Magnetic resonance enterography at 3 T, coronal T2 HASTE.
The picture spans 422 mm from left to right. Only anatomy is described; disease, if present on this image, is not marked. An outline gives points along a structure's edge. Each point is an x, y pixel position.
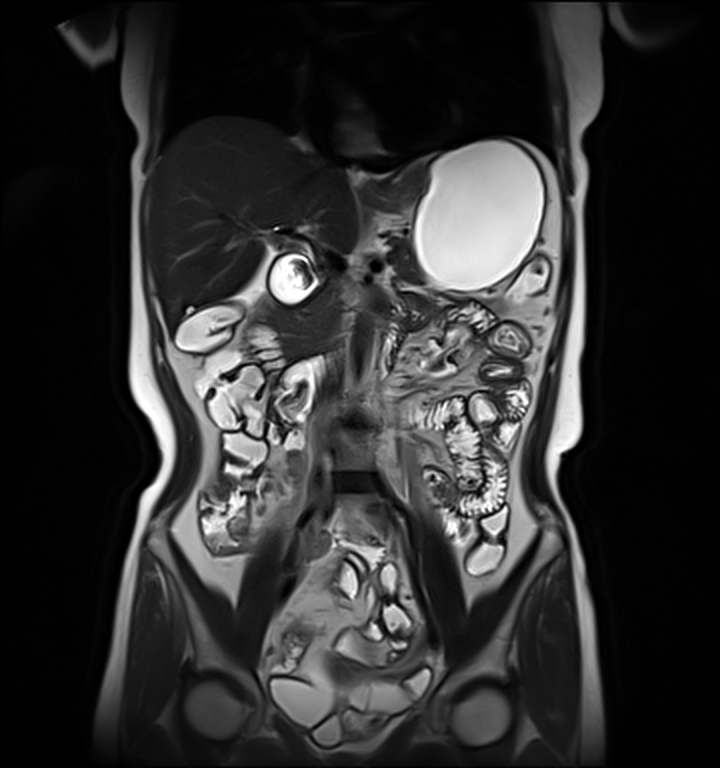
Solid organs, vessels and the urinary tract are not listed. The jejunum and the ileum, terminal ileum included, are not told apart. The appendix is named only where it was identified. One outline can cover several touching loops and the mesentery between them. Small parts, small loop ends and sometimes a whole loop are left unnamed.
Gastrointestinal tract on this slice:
- Stomach: outline 480,138 509,138 523,144 539,160 547,176 547,213 527,259 509,275 481,293 442,291 428,285 410,255 412,210 428,181 430,158 436,152 459,148
- Duodenum: outline 246,322 271,324 281,340 283,355 290,360 310,352 327,352 332,346 343,350 341,367 337,371 330,369 315,392 307,425 288,429 272,407 272,392 262,366 250,361 240,349; outline 284,250 299,250 307,254 323,284 315,299 299,307 276,305 264,289 266,266; outline 392,298 401,300 407,328 399,352 401,365 397,369 390,367 389,375 383,381 364,387 362,380 370,371 372,342 382,331 384,308
- Small intestine: outline 256,464 267,464 267,471 275,478 273,485 261,488 265,498 263,515 256,513 248,485; outline 284,630 291,630 296,636 309,634 311,645 291,673 279,675 307,678 326,694 356,680 403,680 422,664 431,664 433,668 431,685 369,741 320,747 299,723 286,719 268,697 268,666 276,663 276,656 282,651; outline 334,512 343,514 345,529 354,540 377,538 380,544 387,546 387,553 377,567 363,578 357,599 344,599 338,585 340,560 348,550 337,545 330,547 332,536 328,528; outline 368,582 372,588 377,588 379,615 385,626 385,639 391,648 389,661 393,665 385,669 356,665 336,655 332,649 342,630 368,621; outline 408,282 423,282 444,294 471,294 495,308 504,320 523,322 535,338 535,345 523,360 523,375 531,382 531,407 519,422 521,431 513,446 509,489 497,511 477,520 477,537 463,551 450,543 438,510 422,489 422,460 435,462 450,478 458,466 450,461 441,435 410,427 402,419 400,402 402,396 425,404 448,394 469,396 474,388 485,390 486,384 478,379 476,370 490,348 465,321 442,321 440,317 419,331 410,331 404,321 404,298 394,293 396,286
- Appendix: outline 320,530 327,530 329,532 329,535 331,536 331,545 329,546 329,551 327,553 320,555 319,559 314,559 318,553 318,542 320,541 318,539 318,532
- Cecum: outline 218,474 245,478 249,486 247,545 233,555 210,553 198,529 196,494 206,484 213,484
- Ascending colon: outline 218,300 235,300 245,308 231,339 207,355 182,353 172,343 182,316; outline 236,430 243,430 254,440 271,444 265,463 256,463 249,479 214,471 218,467 216,448 220,432
- Transverse colon: outline 232,346 237,346 246,360 261,366 271,392 271,407 288,430 305,434 303,449 274,447 263,439 254,439 243,429 216,431 210,425 204,400 192,387 192,376 202,356; outline 444,322 465,322 473,328 475,355 471,359 462,357 457,362 459,371 447,381 422,379 412,367 410,350 425,344 432,334 441,338; outline 536,252 547,254 553,264 549,289 528,297 523,305 516,305 502,294 518,270
- Descending colon: outline 504,502 511,510 505,536 505,561 495,571 481,577 464,573 464,554 478,537 478,520 497,512
- Sigmoid colon: outline 390,556 399,570 399,591 395,601 413,614 417,624 413,647 397,663 390,661 392,648 386,639 376,587 376,568